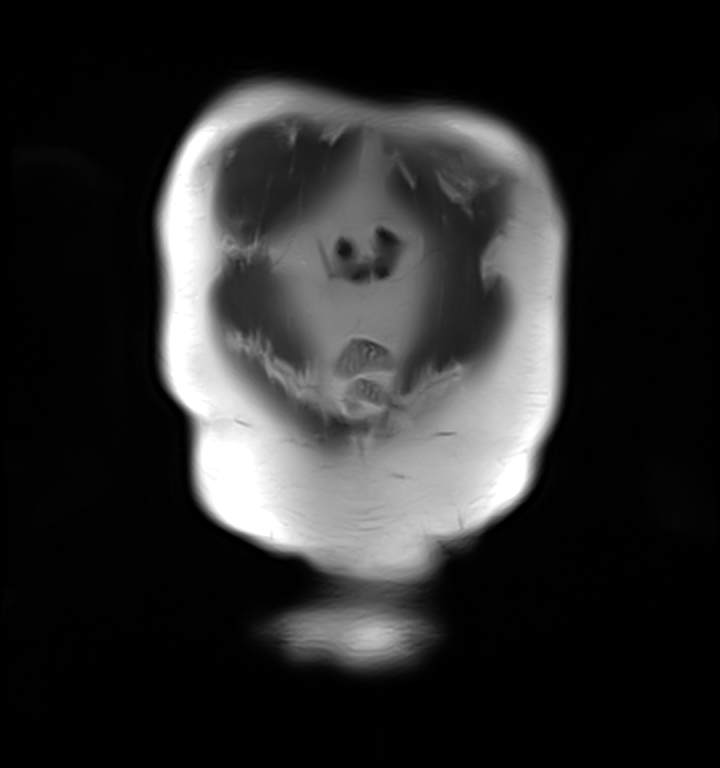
MR enterography, coronal T2-weighted HASTE.
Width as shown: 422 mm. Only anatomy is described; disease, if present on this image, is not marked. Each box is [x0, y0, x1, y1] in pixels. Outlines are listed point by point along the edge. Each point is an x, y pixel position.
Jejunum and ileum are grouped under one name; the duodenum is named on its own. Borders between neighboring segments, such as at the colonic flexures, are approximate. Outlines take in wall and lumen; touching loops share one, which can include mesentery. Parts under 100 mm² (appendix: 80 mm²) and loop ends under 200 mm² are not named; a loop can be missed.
Small intestine, 2 separate parts: box [336, 336, 391, 373]; box [346, 378, 385, 405].
Transverse colon: box [334, 224, 401, 283].